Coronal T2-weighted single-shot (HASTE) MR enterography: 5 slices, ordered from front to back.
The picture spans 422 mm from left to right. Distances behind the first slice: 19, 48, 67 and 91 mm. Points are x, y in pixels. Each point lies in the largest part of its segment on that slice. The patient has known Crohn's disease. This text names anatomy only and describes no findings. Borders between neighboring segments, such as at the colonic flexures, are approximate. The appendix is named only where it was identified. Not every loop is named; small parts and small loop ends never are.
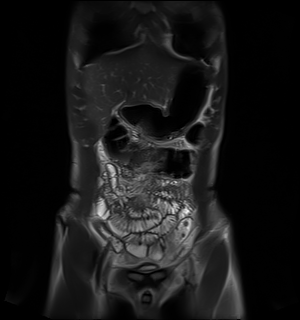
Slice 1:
Stomach (191, 93), small intestine (100, 213), transverse colon (118, 147), sigmoid colon (185, 225).
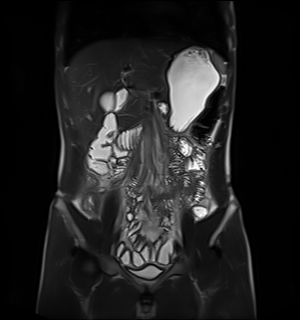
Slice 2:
Stomach (192, 78), duodenum (126, 139), small intestine (185, 149), cecum (96, 199), ascending colon (100, 151), transverse colon (202, 129), sigmoid colon (164, 256).
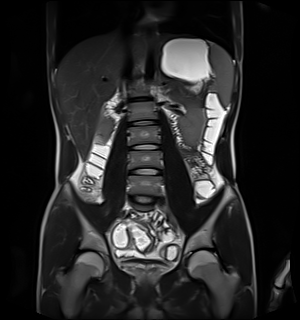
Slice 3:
Stomach (186, 59), duodenum (109, 107), small intestine (193, 171), cecum (86, 184), ascending colon (94, 167), descending colon (216, 113), sigmoid colon (126, 235).
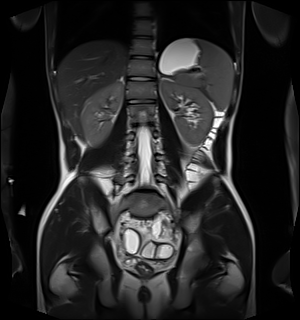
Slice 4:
Stomach (182, 55), small intestine (157, 230), descending colon (192, 172), sigmoid colon (153, 251), rectum (145, 270).
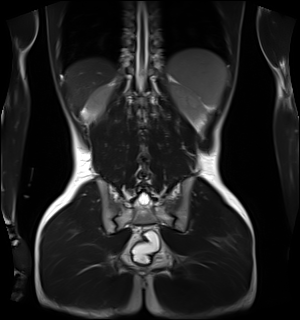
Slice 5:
Sigmoid colon (146, 233), rectum (142, 253).
In order along the tract: stomach (slices 1, 2, 3 and 4); duodenum (slices 2 and 3); small intestine (slices 1, 2, 3 and 4); cecum (slices 2 and 3); ascending colon (slices 2 and 3); transverse colon (slices 1 and 2); descending colon (slices 3 and 4); sigmoid colon (slices 1, 2, 3, 4 and 5); rectum (slices 4 and 5).